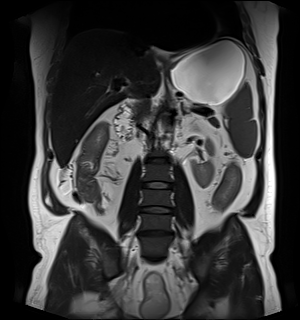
Magnetic resonance enterography at 3 T, coronal T2 HASTE.
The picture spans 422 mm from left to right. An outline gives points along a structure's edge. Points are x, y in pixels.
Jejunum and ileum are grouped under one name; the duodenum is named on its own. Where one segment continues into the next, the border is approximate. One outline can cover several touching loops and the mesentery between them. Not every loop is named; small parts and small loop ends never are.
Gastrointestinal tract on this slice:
- Stomach: outline 223,38 231,39 240,45 246,60 244,77 237,90 224,102 217,105 193,103 186,99 171,84 169,70 174,63 185,54
- Duodenum: outline 123,103 127,103 131,106 134,120 132,138 126,141 121,140 117,136 112,121 114,116 118,112 119,106
- Small bowel: outline 68,165 72,166 71,169 73,178 73,188 68,195 62,195 60,192 56,191 54,178 58,167 60,167 63,170; outline 91,179 98,180 103,193 109,199 108,205 103,211 103,214 100,214 95,209 94,192 91,188 88,187 88,184
- Cecum: outline 89,180 87,187 92,190 94,201 89,204 77,204 72,199 72,194 75,191 74,187 79,182
- Ascending colon: outline 101,121 109,123 110,136 102,151 99,169 94,176 95,178 79,181 74,186 76,159 81,152 82,143 88,133
- Descending colon: outline 231,162 234,162 239,166 242,173 242,184 230,206 224,211 218,211 212,205 212,197 223,177 226,166
- Sigmoid colon: outline 150,272 155,272 159,274 159,275 150,278 145,278 147,274
- Rectum: outline 157,276 160,276 164,282 165,289 170,301 169,311 162,319 145,319 139,311 139,306 144,294 143,280